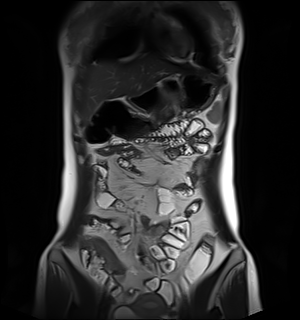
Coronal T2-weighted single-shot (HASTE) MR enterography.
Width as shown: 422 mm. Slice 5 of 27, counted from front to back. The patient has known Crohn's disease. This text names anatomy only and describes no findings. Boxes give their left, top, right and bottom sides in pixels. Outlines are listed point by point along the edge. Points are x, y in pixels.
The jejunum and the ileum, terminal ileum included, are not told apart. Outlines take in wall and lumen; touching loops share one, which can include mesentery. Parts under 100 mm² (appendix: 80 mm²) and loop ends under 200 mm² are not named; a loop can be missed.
The slice passes through the stomach, the jejunum/ileum on both sides, the cecum on the right side, the transverse colon on both sides, the descending colon on the left side and the sigmoid colon.
{"stomach": "box left=126, top=87, right=165, bottom=113; box left=178, top=72, right=227, bottom=118", "jejunum/ileum": "outline (92, 214) (101, 218) (113, 219) (114, 221) (112, 224) (115, 227) (122, 226) (122, 231) (124, 233) (129, 232) (131, 234) (131, 238) (127, 245) (121, 245) (117, 241) (116, 236) (112, 234) (102, 226) (92, 227) (88, 225) (87, 218) (89, 215); outline (94, 236) (101, 237) (125, 267) (124, 276) (117, 280) (123, 291) (125, 292) (129, 288) (139, 290) (139, 294) (133, 301) (129, 303) (118, 301) (110, 294) (105, 286) (96, 283) (88, 273) (87, 270) (92, 263) (90, 237); outline (98, 159) (107, 161) (107, 188) (114, 196) (124, 203) (124, 207) (122, 210) (117, 210) (114, 207) (104, 209) (96, 204) (96, 176) (94, 174) (91, 166); outline (113, 137) (120, 137) (125, 142) (130, 143) (141, 151) (141, 156) (139, 158) (130, 159) (130, 162) (140, 171) (140, 175) (137, 175) (119, 166) (117, 159) (120, 156) (119, 154) (114, 153) (103, 156) (95, 152) (96, 148) (106, 146); outline (197, 118) (203, 121) (205, 127) (210, 130) (212, 134) (212, 137) (209, 141) (210, 149) (204, 155) (204, 157) (207, 160) (206, 166) (198, 177) (194, 187) (194, 193) (190, 196) (183, 196) (171, 192) (170, 199) (174, 205) (173, 212) (168, 215) (159, 215) (156, 211) (158, 204) (157, 189) (159, 187) (170, 189) (175, 185) (183, 182) (186, 173) (191, 169) (194, 160) (201, 155) (193, 153) (189, 155) (179, 155) (171, 160) (165, 154) (164, 150) (166, 147) (161, 142) (148, 141) (137, 144) (133, 140) (152, 131) (158, 124) (166, 125) (179, 120) (193, 121); outline (197, 198) (200, 198) (202, 203) (199, 210) (193, 213) (187, 219) (190, 223) (190, 235) (185, 248) (180, 252) (176, 259) (175, 268) (160, 276) (156, 274) (154, 270) (152, 270) (140, 259) (138, 253) (141, 254) (142, 257) (145, 256) (154, 262) (155, 260) (151, 256) (148, 249) (157, 241) (159, 236) (150, 235) (144, 232) (140, 216) (147, 216) (150, 220) (149, 223) (151, 225) (166, 221) (173, 215) (182, 215) (185, 208); box left=144, top=276, right=159, bottom=291", "cecum": "box left=80, top=235, right=91, bottom=268", "transverse colon": "outline (164, 80) (172, 80) (183, 92) (182, 96) (179, 99) (179, 105) (174, 103) (176, 111) (169, 122) (158, 123) (152, 130) (132, 140) (128, 140) (113, 134) (108, 140) (102, 143) (89, 143) (86, 141) (84, 137) (84, 130) (90, 123) (92, 115) (105, 101) (120, 100) (138, 114) (146, 118) (148, 118) (153, 113) (161, 113) (165, 109) (165, 103) (167, 101) (162, 89) (162, 81)", "descending colon": "box left=199, top=233, right=215, bottom=255", "sigmoid colon": "outline (198, 243) (202, 251) (209, 256) (214, 253) (214, 256) (207, 269) (190, 286) (188, 293) (179, 300) (177, 300) (174, 305) (170, 306) (155, 291) (160, 285) (162, 279) (166, 279) (172, 283) (177, 280) (183, 273) (183, 270) (187, 265)"}